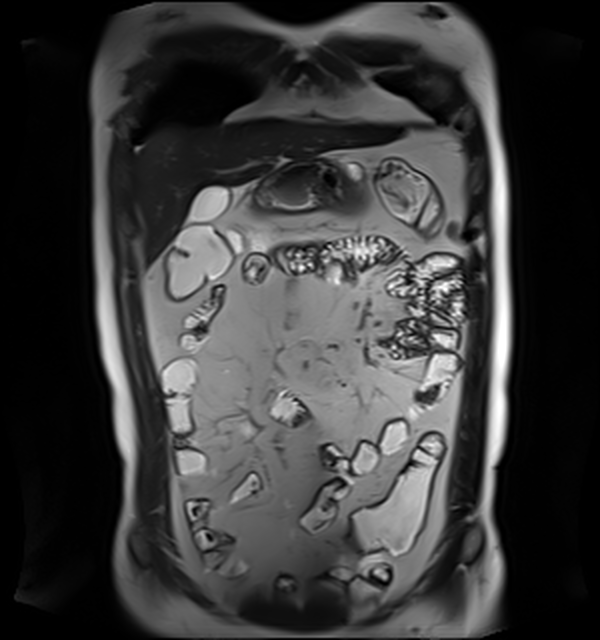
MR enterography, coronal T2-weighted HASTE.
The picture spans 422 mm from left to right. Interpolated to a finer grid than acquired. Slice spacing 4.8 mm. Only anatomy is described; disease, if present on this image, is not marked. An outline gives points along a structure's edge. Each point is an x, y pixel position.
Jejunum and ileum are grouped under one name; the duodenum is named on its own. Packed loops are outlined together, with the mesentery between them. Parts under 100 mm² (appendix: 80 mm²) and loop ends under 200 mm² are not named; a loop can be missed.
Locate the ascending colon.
Outline 172,246 179,246 197,258 207,276 207,283 185,301 170,301 164,295 160,256.
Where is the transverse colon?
Outline 190,222 209,222 220,232 237,230 245,238 247,245 243,253 215,281 208,281 206,268 197,257 179,245 170,247 176,234; outline 388,156 405,160 414,170 429,178 429,185 413,217 405,223 386,211 372,187 376,166.
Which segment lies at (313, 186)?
Stomach.
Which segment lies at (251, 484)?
Jejunum/ileum.
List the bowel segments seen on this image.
This slice shows the stomach on both sides of the midline, the jejunum/ileum on both sides of the midline, the ascending colon on the patient's right, the transverse colon on both sides of the midline, the descending colon on the patient's left and the sigmoid colon on the patient's left.